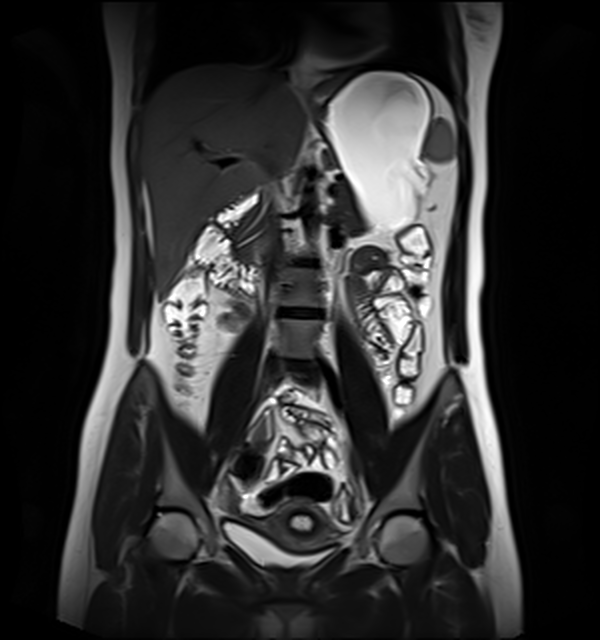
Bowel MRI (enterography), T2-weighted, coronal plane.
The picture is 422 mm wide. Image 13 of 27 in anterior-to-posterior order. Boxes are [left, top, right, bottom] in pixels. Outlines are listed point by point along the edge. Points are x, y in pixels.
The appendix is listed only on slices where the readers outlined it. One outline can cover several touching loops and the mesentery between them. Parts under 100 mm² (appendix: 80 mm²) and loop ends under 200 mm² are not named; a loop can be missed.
The stomach occupies box [316, 68, 433, 231].
Duodenum: outline 254,190 261,192 261,201 231,238 235,255 244,262 255,262 263,270 257,297 248,297 228,293 214,285 204,266 194,259 194,244 220,208.
The small bowel lies in 4 separate regions: box [216, 298, 249, 331]; box [216, 482, 237, 513]; outline 282,382 319,398 319,403 331,416 339,461 333,469 300,469 287,479 264,487 262,478 276,455 280,436 287,436 294,446 308,441 280,417 277,407 266,403 274,388; outline 364,244 379,246 389,254 391,263 401,268 407,284 405,295 417,320 407,339 395,350 391,364 393,381 389,385 380,381 346,299 344,280 348,275 350,252.
The ascending colon lies at box [162, 266, 209, 377].
The descending colon lies in 2 separate regions: outline 410,222 421,224 433,244 429,279 423,284 423,291 431,296 425,319 416,315 420,290 415,285 406,289 408,284 402,275 400,250 394,241 396,232; outline 416,322 423,326 425,334 421,375 411,385 404,385 402,378 394,373 394,364 398,350 410,337.
The sigmoid colon appears in 2 parts: outline 264,408 271,408 273,412 275,435 265,452 263,471 249,489 271,488 300,472 321,472 333,478 334,494 340,488 347,492 349,511 353,516 351,523 342,523 336,517 331,499 312,501 307,497 282,497 275,507 261,515 248,515 238,511 238,502 232,486 226,481 226,474 242,449 248,428; outline 400,378 404,386 413,386 415,393 411,403 398,413 392,399 392,390.